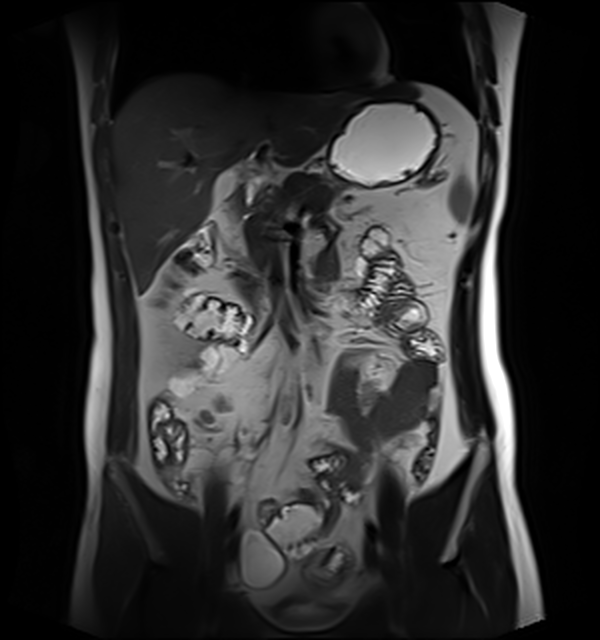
Bowel MRI (enterography), T2-weighted, coronal plane.
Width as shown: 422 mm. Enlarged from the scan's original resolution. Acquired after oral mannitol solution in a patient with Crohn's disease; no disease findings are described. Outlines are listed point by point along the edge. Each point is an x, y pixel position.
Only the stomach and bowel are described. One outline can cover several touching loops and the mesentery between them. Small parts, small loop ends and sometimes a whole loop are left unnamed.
This slice shows the stomach on the left side, the duodenum on the right side, the small intestine on both sides, the cecum on the right side, the ascending colon on the right side, the transverse colon on both sides, the descending colon on the left side and the sigmoid colon.
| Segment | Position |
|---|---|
| stomach | outline 376,100 413,100 423,104 439,124 441,141 433,159 403,183 358,189 342,183 330,173 326,165 326,150 346,118 362,104 |
| duodenum | outline 244,180 263,180 265,183 257,196 253,213 240,221 232,215 228,202 |
| small intestine | outline 174,416 187,424 189,432 187,459 177,473 168,465 170,448 162,429 162,424 169,422; outline 214,340 231,342 237,350 237,359 207,389 189,397 176,397 170,393 170,378 181,376 188,368 197,368 198,354; outline 390,250 399,254 403,271 415,284 417,297 429,310 427,325 441,338 445,352 445,359 437,366 437,385 429,392 427,415 415,432 415,443 409,447 400,445 399,435 389,439 371,436 377,445 367,454 359,503 341,508 333,529 317,542 317,553 307,561 290,559 275,585 254,589 246,585 240,575 238,554 244,538 252,530 260,529 256,515 258,502 273,498 280,504 287,504 296,499 300,488 319,492 314,474 306,462 312,456 329,452 332,446 350,452 364,451 346,433 346,420 328,409 330,380 338,356 346,350 361,350 355,363 359,370 357,405 364,414 390,387 398,368 406,361 395,337 384,333 365,315 350,311 352,290 362,285 370,262 |
| cecum | outline 158,422 163,422 161,429 169,448 167,465 174,474 189,484 187,497 176,497 170,493 152,463 148,426 |
| ascending colon | outline 166,268 185,276 187,285 163,307 152,307 148,300 160,293 158,284; outline 156,396 167,398 173,417 169,421 148,425 148,406; outline 206,222 213,222 215,226 215,259 205,271 190,275 174,263 174,254 182,242 |
| transverse colon | outline 196,292 215,294 222,302 237,304 257,316 259,321 249,334 249,351 245,357 238,357 236,346 227,339 196,341 174,331 174,310; outline 372,226 383,226 389,232 389,245 370,257 363,275 358,275 356,258 360,255 360,240 |
| descending colon | outline 440,158 443,158 443,167 447,170 447,177 437,185 418,187 416,182; outline 436,398 441,398 439,437 435,449 428,451 422,448 425,448 428,443 428,432 430,431 428,416 434,407 |
| sigmoid colon | outline 330,546 343,546 351,550 349,567 345,575 329,589 312,589 302,581 302,568 314,554 327,550; outline 420,450 435,450 435,457 427,479 421,485 416,485 412,464 |